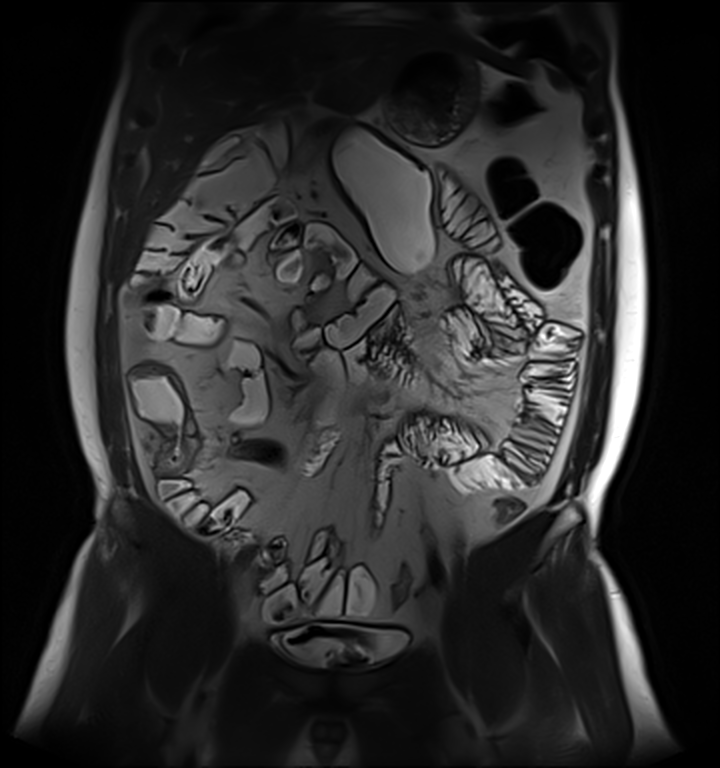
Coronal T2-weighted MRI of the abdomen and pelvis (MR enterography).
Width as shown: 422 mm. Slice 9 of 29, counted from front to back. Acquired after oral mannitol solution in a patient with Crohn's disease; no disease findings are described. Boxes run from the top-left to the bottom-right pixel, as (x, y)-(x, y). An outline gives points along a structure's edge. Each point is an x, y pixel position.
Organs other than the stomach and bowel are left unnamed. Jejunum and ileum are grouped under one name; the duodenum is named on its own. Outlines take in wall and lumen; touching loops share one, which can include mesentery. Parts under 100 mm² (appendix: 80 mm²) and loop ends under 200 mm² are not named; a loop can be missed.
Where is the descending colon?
Outline (504, 154) (523, 160) (539, 186) (540, 200) (561, 204) (583, 228) (583, 247) (577, 259) (565, 279) (551, 289) (536, 287) (524, 275) (518, 248) (506, 233) (506, 222) (496, 215) (488, 193) (486, 168).
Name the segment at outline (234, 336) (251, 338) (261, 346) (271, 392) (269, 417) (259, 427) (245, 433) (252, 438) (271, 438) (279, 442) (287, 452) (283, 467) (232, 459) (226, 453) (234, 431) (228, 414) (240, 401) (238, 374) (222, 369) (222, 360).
Small intestine.
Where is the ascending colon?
Box (128, 360)-(193, 421); outline (190, 182) (210, 192) (277, 192) (277, 195) (256, 201) (237, 223) (225, 231) (204, 237) (185, 256) (183, 263) (165, 278) (159, 297) (142, 301) (142, 292) (132, 285) (136, 264) (150, 236) (154, 235) (156, 224) (176, 205).
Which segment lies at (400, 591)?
Sigmoid colon.
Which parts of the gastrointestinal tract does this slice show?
The slice passes through the stomach, the duodenum, the small intestine on both sides of the midline, the ascending colon on the patient's right, the transverse colon on both sides of the midline, the descending colon on the patient's left and the sigmoid colon on the patient's left.